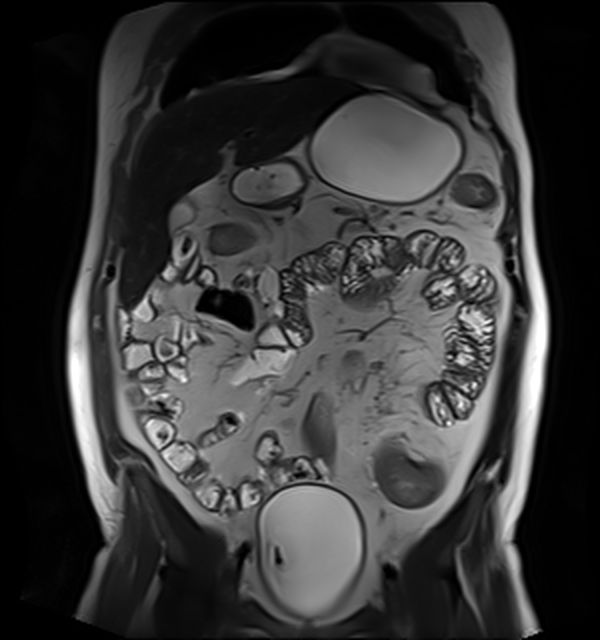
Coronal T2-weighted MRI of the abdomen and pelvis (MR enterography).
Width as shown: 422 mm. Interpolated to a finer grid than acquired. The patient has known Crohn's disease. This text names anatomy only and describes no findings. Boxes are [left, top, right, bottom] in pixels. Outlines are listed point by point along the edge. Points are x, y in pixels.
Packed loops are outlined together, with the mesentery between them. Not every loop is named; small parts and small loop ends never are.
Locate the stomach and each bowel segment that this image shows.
Seen on this image: the stomach on both sides, the small intestine on both sides, the transverse colon on both sides, the descending colon on the left side and the sigmoid colon.
The stomach appears in 2 parts: box [230, 156, 307, 209]; box [306, 90, 465, 205].
The small intestine appears in 2 parts: outline 150,292 153,292 159,313 149,323 134,319 131,322 134,338 151,342 156,336 169,332 172,314 179,314 184,320 199,320 207,326 203,335 209,338 209,343 198,343 187,352 189,381 178,383 171,377 165,378 165,389 183,402 183,413 175,420 177,439 195,444 202,432 216,425 220,414 243,414 243,421 235,433 197,450 199,457 209,466 209,475 224,488 235,488 244,480 259,478 260,464 254,457 254,448 266,430 273,430 283,448 284,458 315,456 322,462 329,462 329,479 294,481 275,487 268,485 261,503 229,515 208,511 194,499 192,492 176,479 174,472 142,435 136,423 136,408 126,395 136,384 128,379 120,361 118,308 127,308 129,312 142,296; outline 182,230 195,232 199,265 213,268 218,290 231,290 232,280 248,266 271,266 274,270 283,270 296,256 315,250 326,242 347,246 358,236 389,234 405,238 414,230 433,230 440,236 455,238 465,248 466,264 485,266 493,274 499,298 495,312 495,357 471,415 463,421 456,421 451,427 438,427 424,411 424,388 426,384 439,380 444,369 446,348 442,334 454,321 458,309 457,303 437,311 428,307 420,293 428,275 427,269 412,271 407,285 399,293 386,295 369,309 348,305 340,295 337,279 321,291 308,295 305,313 313,328 313,337 307,345 299,348 287,369 275,380 273,391 265,397 256,397 259,381 248,379 234,383 234,372 250,357 250,352 256,347 256,332 268,318 258,300 250,297 253,329 240,331 209,313 194,309 194,304 206,289 197,281 190,279 182,283 179,277 167,281 160,279 162,268 170,261 168,248, minus the area inside outline 376,268 385,268 386,270 389,270 389,273 387,275 382,275 381,277 376,277 372,273.
Transverse colon, 2 separate parts: box [206, 222, 255, 257]; box [452, 170, 493, 209].
Descending colon: outline 494,184 499,188 497,190 497,197 503,205 501,207 492,207 491,209 474,209 480,204 483,204 490,197 490,194 494,189.
Sigmoid colon, 2 separate parts: box [302, 390, 337, 461]; box [372, 432, 445, 509].